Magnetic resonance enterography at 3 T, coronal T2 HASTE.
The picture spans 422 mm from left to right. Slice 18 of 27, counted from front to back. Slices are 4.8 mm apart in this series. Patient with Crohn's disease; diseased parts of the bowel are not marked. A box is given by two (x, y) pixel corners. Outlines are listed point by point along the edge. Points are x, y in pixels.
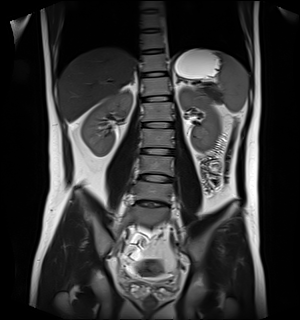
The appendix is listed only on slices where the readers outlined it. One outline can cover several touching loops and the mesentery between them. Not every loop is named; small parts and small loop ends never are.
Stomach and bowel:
- Stomach: box (173, 48)-(221, 80)
- Small bowel: outline (137, 231) (143, 233) (149, 239) (149, 243) (143, 249) (141, 258) (126, 266) (121, 259) (121, 255) (127, 242); outline (223, 133) (225, 133) (227, 137) (221, 153) (220, 185) (219, 189) (209, 197) (205, 195) (203, 190) (203, 182) (199, 173) (199, 166) (201, 159) (205, 155) (213, 153) (215, 143) (219, 135)
- Descending colon: outline (233, 117) (238, 118) (239, 123) (237, 127) (237, 139) (230, 158) (229, 171) (226, 175) (228, 177) (228, 182) (225, 183) (223, 178) (224, 154) (226, 152) (227, 145) (230, 138)
- Sigmoid colon: box (136, 259)-(166, 277)
- Rectum: box (142, 293)-(158, 311)